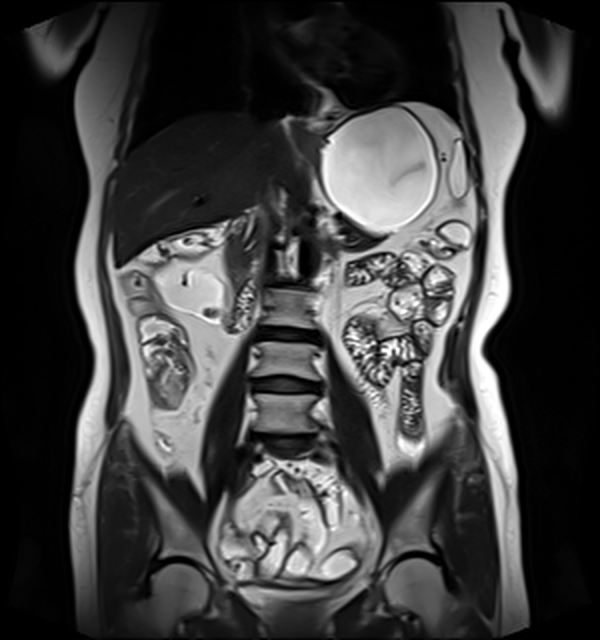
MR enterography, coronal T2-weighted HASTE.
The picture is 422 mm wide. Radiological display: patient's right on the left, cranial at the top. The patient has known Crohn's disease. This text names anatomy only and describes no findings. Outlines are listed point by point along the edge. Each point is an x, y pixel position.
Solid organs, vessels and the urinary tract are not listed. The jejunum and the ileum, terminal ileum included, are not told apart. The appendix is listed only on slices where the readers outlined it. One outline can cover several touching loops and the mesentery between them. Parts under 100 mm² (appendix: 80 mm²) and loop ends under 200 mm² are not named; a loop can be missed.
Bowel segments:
- Stomach: outline 388,104 409,108 433,136 441,158 439,195 435,203 399,229 389,233 370,233 338,213 322,193 316,177 318,148 322,138 342,120
- Duodenum: outline 242,210 249,212 249,227 243,232 243,239 234,237 226,241 222,249 222,238 228,222; outline 240,268 249,270 255,278 259,297 253,319 241,331 228,333 224,329 222,318 232,311 232,302 238,291 234,274
- Small intestine: outline 262,458 273,460 276,468 294,476 313,478 318,474 331,474 343,488 341,521 337,529 329,534 325,547 313,558 309,571 297,579 252,577 242,581 218,553 220,526 224,522 235,524 247,536 261,528 272,512 285,512 291,518 291,543 297,542 304,533 300,498 291,491 276,493 269,473 258,477 245,493 234,495 250,475 252,466; outline 418,242 453,270 455,293 449,317 433,332 431,353 421,362 421,409 425,412 425,429 412,437 398,427 402,366 397,368 385,388 385,407 372,405 360,389 358,370 342,343 342,328 350,316 369,312 381,318 379,335 382,338 401,334 406,329 384,313 388,288 381,281 346,287 344,266 350,260 376,252 401,254 404,250 415,250
- Cecum: outline 148,394 154,400 181,400 184,396 185,399 175,411 158,411 152,407
- Ascending colon: outline 128,270 143,272 153,280 161,299 169,306 171,317 189,334 195,377 181,399 154,399 146,391 136,318 126,307 126,296 120,285 120,276; outline 198,230 211,230 217,234 219,245 195,261 174,259 165,265 148,265 138,259 144,248 158,240
- Transverse colon: outline 174,260 185,262 186,268 205,266 229,286 229,303 225,315 217,323 176,311 162,299 152,266 165,266
- Descending colon: outline 446,220 465,222 471,228 471,245 467,249 460,247 451,257 438,259 420,245 418,238 424,232 435,232; outline 456,138 467,148 469,193 463,201 454,201 448,189 448,164 452,161 452,142
- Sigmoid colon: outline 348,544 355,546 361,558 359,569 343,579 326,579 320,573 322,560 332,550; outline 396,428 412,438 425,432 429,436 425,451 415,459 400,455 392,441 392,432